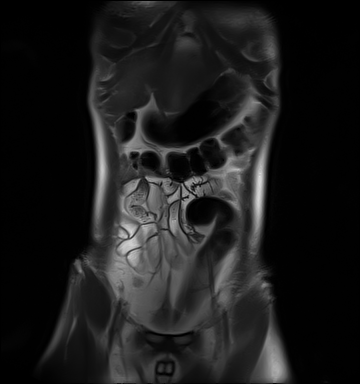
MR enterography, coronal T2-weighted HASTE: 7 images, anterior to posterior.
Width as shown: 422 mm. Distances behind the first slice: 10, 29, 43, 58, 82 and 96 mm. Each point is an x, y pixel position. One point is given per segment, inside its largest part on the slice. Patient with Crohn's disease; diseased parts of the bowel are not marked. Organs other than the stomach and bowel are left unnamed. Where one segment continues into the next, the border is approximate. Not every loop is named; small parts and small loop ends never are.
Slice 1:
Stomach (214, 108), small intestine (130, 243), transverse colon (179, 167), sigmoid colon (201, 212).
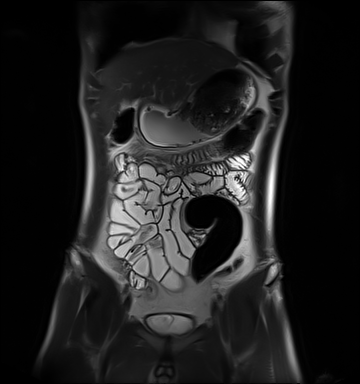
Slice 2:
Stomach (226, 95), small intestine (236, 186), transverse colon (240, 138), sigmoid colon (201, 212).
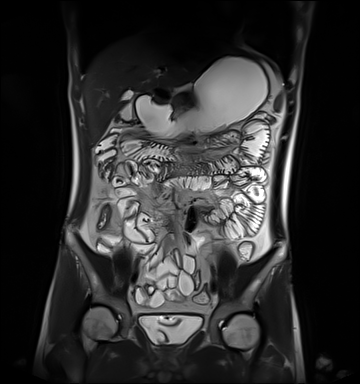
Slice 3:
Stomach (233, 87), small intestine (256, 171), ascending colon (106, 161), transverse colon (269, 119), descending colon (246, 249), sigmoid colon (203, 297).
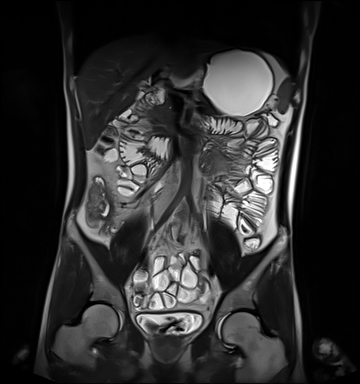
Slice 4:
Stomach (238, 82), duodenum (159, 146), small intestine (266, 186), cecum (94, 206), ascending colon (105, 148), transverse colon (273, 122), descending colon (249, 243), sigmoid colon (174, 229).
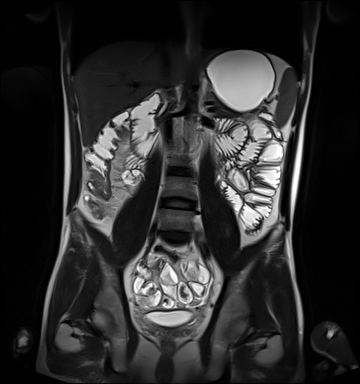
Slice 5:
Stomach (242, 79), duodenum (144, 135), small intestine (276, 175), cecum (97, 211), ascending colon (98, 157), transverse colon (266, 116), descending colon (276, 132), sigmoid colon (157, 248).
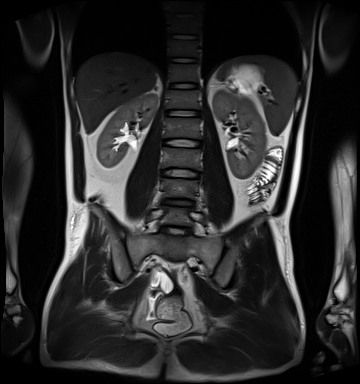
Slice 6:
Stomach (247, 78), small intestine (164, 277), descending colon (274, 156), sigmoid colon (172, 274), rectum (173, 320).
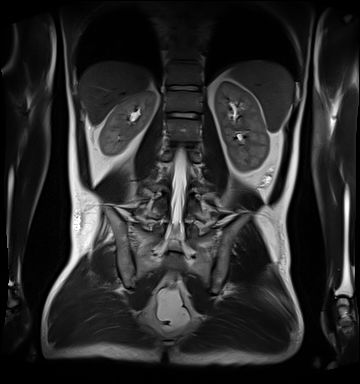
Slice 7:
Descending colon (266, 179), rectum (170, 311).
In order along the tract: stomach on slices 1, 2, 3, 4, 5 and 6; duodenum on slices 4 and 5; small intestine on slices 1, 2, 3, 4, 5 and 6; cecum on slices 4 and 5; ascending colon on slices 3, 4 and 5; transverse colon on slices 1, 2, 3, 4 and 5; descending colon on slices 3, 4, 5, 6 and 7; sigmoid colon on slices 1, 2, 3, 4, 5 and 6; rectum on slices 6 and 7.